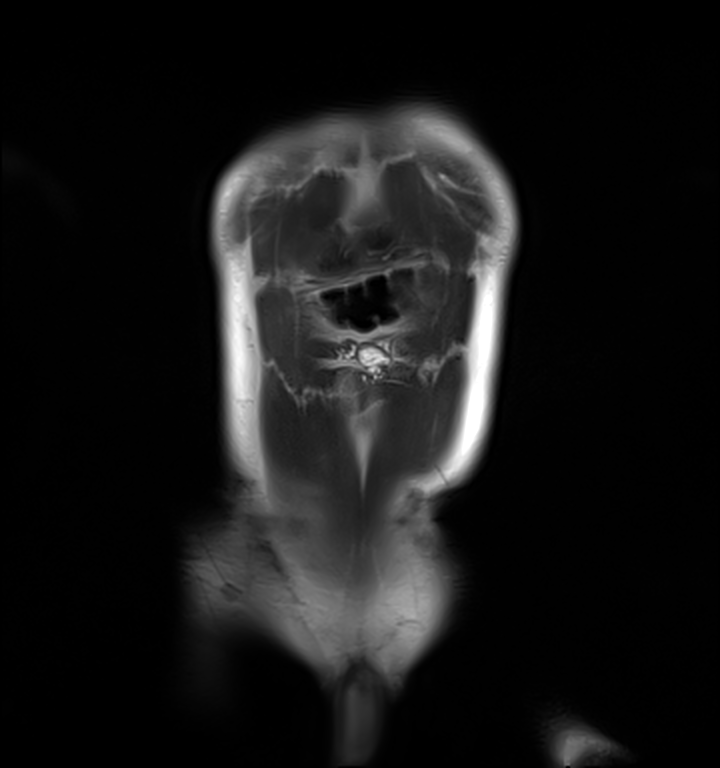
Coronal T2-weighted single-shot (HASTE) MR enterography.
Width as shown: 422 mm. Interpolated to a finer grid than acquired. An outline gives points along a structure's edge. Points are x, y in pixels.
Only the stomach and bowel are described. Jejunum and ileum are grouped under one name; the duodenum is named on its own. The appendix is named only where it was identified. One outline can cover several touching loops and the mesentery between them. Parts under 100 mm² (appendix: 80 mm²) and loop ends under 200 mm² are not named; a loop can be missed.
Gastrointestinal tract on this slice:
- Stomach: outline 372,230 393,232 403,242 405,251 393,259 358,267 341,275 326,275 318,271 318,260 332,248
- Jejunum/ileum: outline 422,332 431,332 433,343 417,353 396,355 395,361 405,369 375,387 361,391 312,391 309,387 294,387 282,377 282,370 291,366 294,360 313,360 320,366 360,367 349,359 330,359 308,353 308,342 369,342
- Transverse colon: outline 400,268 415,272 415,285 413,305 397,321 360,333 342,329 328,319 320,301 324,290 351,286 378,274 387,276